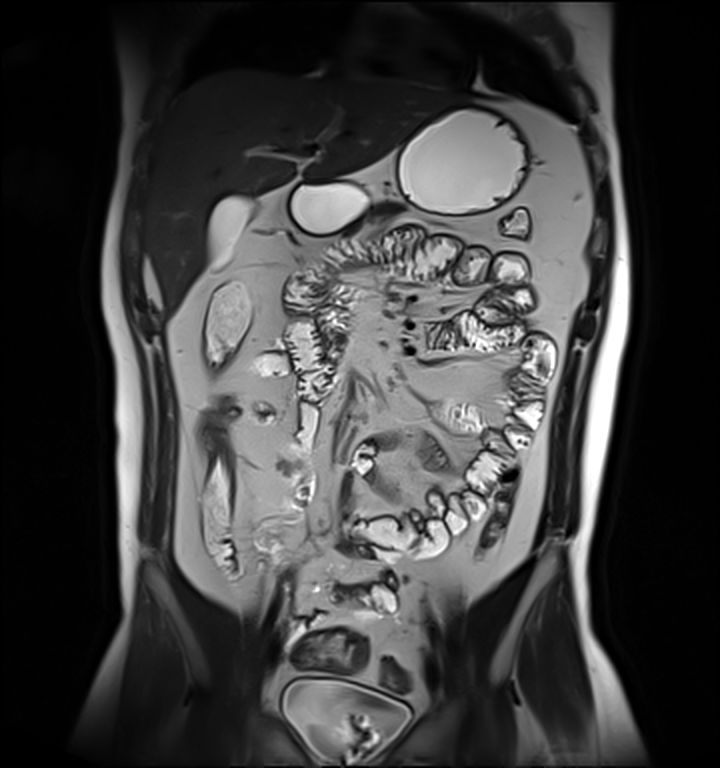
Coronal T2-weighted single-shot (HASTE) MR enterography.
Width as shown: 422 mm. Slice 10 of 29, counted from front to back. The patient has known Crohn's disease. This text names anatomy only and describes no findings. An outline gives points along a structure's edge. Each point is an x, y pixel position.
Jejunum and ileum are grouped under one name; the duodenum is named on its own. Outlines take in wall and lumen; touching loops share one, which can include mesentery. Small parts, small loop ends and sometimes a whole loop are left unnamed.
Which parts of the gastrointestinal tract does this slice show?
Seen on this image: the stomach on both sides of the midline, the small intestine (jejunum and ileum) on both sides of the midline, the cecum on the patient's right, the ascending colon on the patient's right, the transverse colon on both sides of the midline, the descending colon on the patient's left and the sigmoid colon.
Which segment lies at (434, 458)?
Small intestine (jejunum and ileum).
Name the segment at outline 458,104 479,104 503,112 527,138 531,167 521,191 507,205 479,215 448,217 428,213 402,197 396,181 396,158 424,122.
Stomach.
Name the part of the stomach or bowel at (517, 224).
Transverse colon.
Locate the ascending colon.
Outline 212,394 235,394 235,403 241,408 233,427 227,430 227,441 196,429 196,414 204,406 214,403 210,399; outline 232,324 243,324 249,328 249,335 221,375 212,377 202,363 202,334 212,326.
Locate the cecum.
Outline 196,430 200,434 213,434 219,440 205,455 200,455 194,447.